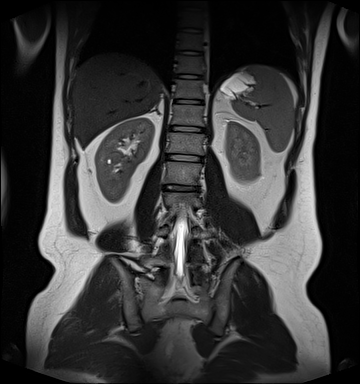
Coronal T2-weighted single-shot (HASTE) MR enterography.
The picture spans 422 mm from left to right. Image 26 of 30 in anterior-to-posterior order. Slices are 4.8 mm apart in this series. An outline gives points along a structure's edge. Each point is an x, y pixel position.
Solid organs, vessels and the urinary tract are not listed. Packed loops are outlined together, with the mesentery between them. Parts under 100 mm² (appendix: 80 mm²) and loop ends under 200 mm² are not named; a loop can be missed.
{"stomach": "outline 242,69 248,71 255,77 256,84 254,89 247,95 229,99 220,91 219,87 231,74"}